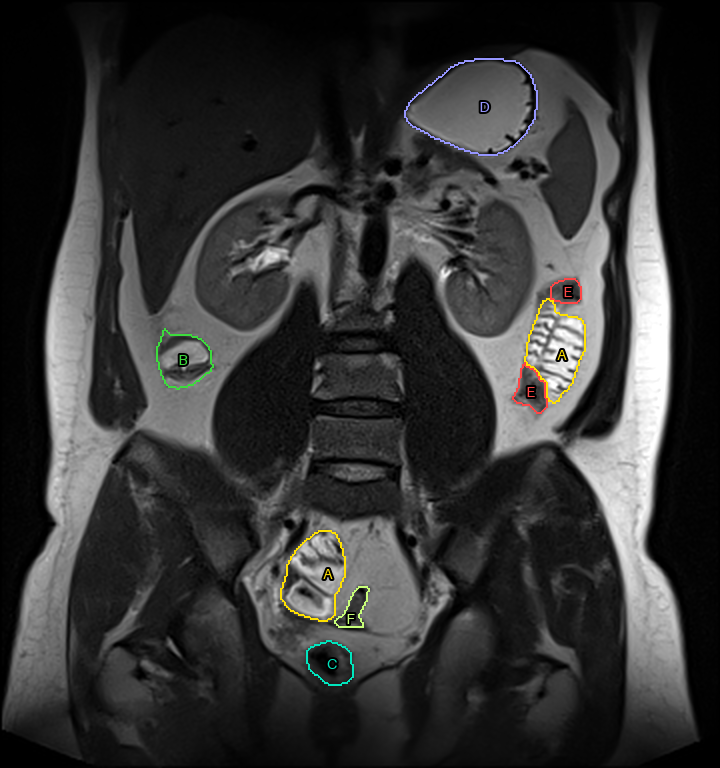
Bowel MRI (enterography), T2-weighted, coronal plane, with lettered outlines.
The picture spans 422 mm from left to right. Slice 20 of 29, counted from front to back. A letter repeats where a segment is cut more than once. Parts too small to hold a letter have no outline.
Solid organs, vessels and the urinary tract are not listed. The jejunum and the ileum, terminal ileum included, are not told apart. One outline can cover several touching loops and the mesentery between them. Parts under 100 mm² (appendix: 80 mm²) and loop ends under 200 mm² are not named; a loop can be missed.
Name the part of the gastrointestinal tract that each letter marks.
A: jejunum/ileum
B: ascending colon
C: rectum
D: stomach
E: descending colon
F: sigmoid colon